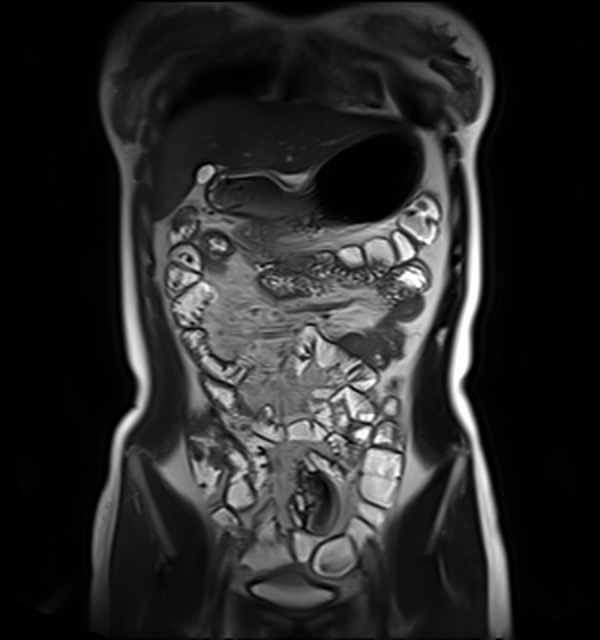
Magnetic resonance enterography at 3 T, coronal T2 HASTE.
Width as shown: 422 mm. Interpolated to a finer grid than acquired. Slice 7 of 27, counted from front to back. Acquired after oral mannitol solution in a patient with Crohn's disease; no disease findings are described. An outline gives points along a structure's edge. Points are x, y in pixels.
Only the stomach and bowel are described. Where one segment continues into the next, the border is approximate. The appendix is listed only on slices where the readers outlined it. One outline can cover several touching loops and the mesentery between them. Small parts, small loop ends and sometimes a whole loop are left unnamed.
The slice passes through the stomach on both sides of the midline, the jejunum/ileum on both sides of the midline, the cecum on the patient's right, the ascending colon on the patient's right, the transverse colon on both sides of the midline, the descending colon on the patient's left and the sigmoid colon.
The stomach occupies outline 392,124 409,126 419,132 427,163 413,195 385,221 347,227 296,229 269,215 236,217 220,213 212,209 204,197 206,184 218,172 244,166 259,166 299,188 312,177 322,156 346,138 362,130.
Jejunum/ileum: outline 242,220 283,222 285,231 281,237 257,242 276,254 287,256 331,250 335,259 348,270 376,272 389,272 419,258 431,272 431,285 423,292 425,307 421,315 401,324 405,332 405,353 381,372 373,390 377,419 347,479 338,483 335,479 310,473 300,465 310,448 329,456 330,450 325,443 282,441 269,452 271,473 257,494 257,503 239,514 241,523 249,530 258,510 269,502 275,508 277,519 287,524 286,504 296,489 296,474 299,474 301,487 311,494 305,510 305,527 317,538 317,543 307,563 290,563 259,573 238,563 236,542 210,519 210,510 222,499 226,485 226,472 216,463 216,452 220,447 218,436 235,434 241,438 240,428 250,418 234,419 221,409 210,407 212,404 198,383 198,368 180,341 180,330 174,323 164,285 170,230 184,236 199,236 206,230 223,232 226,226, not counting the area inside outline 238,248 245,252 247,263 257,272 257,285 276,300 325,296 334,288 355,290 369,286 387,306 387,313 363,333 350,331 339,339 330,339 315,323 304,323 295,330 291,351 283,358 283,369 296,378 312,364 325,372 325,381 309,390 305,402 309,417 298,417 284,423 271,403 264,403 252,411 238,391 254,367 252,358 238,355 224,359 210,347 208,330 202,325 202,320 204,310 218,299 220,292 204,277 204,272 219,272.
Cecum: outline 186,432 209,432 219,438 215,463 223,472 225,481 219,488 217,501 213,503 200,499 192,481 188,467.
The ascending colon lies at outline 196,408 215,408 229,428 229,433 214,435 209,431 188,431 188,414.
Transverse colon, 2 separate parts: outline 182,206 197,208 199,231 193,235 184,235 172,229 172,218; outline 420,192 429,192 437,198 441,219 437,237 429,245 422,245 413,261 389,271 376,271 348,269 336,259 334,252 344,244 359,244 370,236 387,236 396,227 402,208.
The descending colon lies at outline 392,374 399,374 405,380 401,392 401,423 407,436 407,467 397,494 397,505 386,515 377,505 358,503 356,472 362,448 378,419 382,388.
The sigmoid colon appears in 2 parts: outline 298,466 316,478 327,478 339,492 337,519 325,535 314,535 306,527 306,510 316,494 306,489 306,480 298,471; outline 356,504 371,504 381,508 387,516 385,525 361,550 361,561 351,573 341,579 326,579 316,575 308,565 316,544 339,534 350,516 354,515.